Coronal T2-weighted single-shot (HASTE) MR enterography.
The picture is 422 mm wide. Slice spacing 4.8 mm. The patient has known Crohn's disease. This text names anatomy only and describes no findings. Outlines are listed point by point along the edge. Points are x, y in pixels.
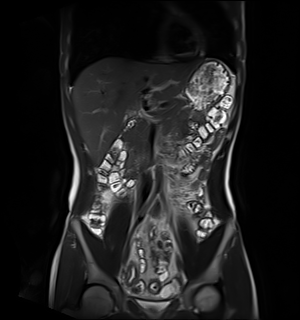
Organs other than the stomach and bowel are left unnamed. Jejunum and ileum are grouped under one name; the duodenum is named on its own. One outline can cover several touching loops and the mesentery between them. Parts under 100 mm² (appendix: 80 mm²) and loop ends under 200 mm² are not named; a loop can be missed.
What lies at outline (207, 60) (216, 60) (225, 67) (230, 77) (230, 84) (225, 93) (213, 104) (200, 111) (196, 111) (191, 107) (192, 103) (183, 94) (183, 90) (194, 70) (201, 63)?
Stomach.
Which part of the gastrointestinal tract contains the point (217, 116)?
Transverse colon.
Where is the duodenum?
Outline (132, 115) (136, 115) (135, 116) (136, 119) (134, 121) (134, 124) (125, 131) (123, 131) (122, 127) (124, 126) (124, 125) (129, 120) (130, 116); outline (143, 155) (147, 156) (148, 161) (143, 167) (138, 167) (137, 171) (136, 171) (133, 161) (136, 158) (139, 159).
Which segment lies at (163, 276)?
Small intestine.
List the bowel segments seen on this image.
This slice shows the stomach on the patient's left, the duodenum, the small intestine on both sides of the midline, the ascending colon on the patient's right, the transverse colon on both sides of the midline and the sigmoid colon.